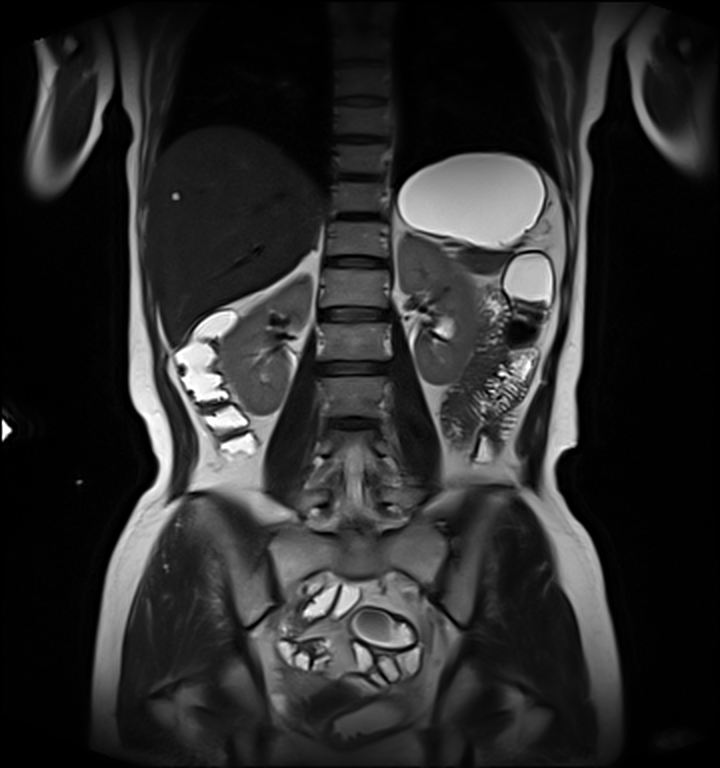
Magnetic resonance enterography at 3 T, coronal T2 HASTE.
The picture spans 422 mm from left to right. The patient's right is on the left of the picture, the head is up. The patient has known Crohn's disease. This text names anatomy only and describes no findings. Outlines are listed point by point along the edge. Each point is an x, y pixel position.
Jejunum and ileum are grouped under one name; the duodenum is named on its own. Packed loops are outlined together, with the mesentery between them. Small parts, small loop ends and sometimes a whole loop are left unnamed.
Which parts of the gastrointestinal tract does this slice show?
Seen on this image: the stomach on the left side, the small intestine on both sides, the ascending colon on the right side, the descending colon on the left side, the sigmoid colon and the rectum.
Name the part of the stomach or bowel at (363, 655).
Small intestine.
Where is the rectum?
Outline 380,694 393,694 403,702 407,719 401,727 345,747 330,745 324,739 324,728 336,714.
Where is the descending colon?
Outline 482,426 493,426 497,430 503,440 503,449 491,465 472,467 468,460 474,449 474,436; outline 526,248 541,250 553,258 557,295 537,341 531,347 510,347 504,333 510,317 510,298 500,289 500,278 508,260.
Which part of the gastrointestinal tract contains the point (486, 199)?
Stomach.